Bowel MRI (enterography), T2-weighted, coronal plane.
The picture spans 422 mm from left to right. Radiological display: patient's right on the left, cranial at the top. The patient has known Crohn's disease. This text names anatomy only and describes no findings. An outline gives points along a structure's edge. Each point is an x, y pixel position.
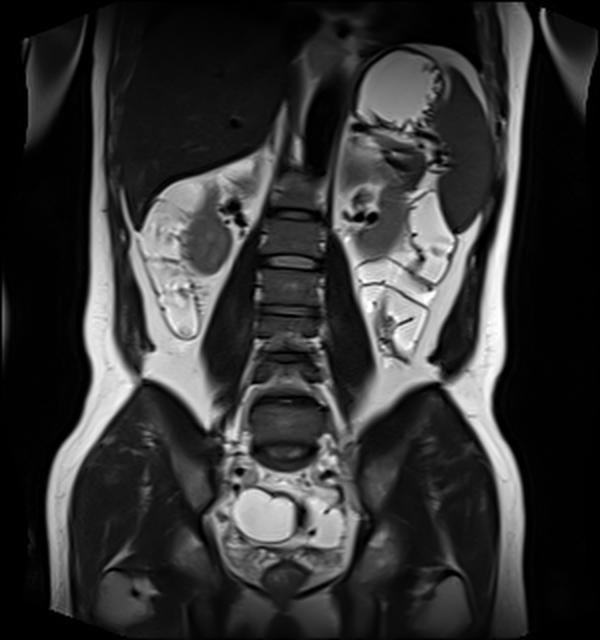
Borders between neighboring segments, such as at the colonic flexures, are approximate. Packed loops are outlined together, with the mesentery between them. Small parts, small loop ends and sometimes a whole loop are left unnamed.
This slice shows the stomach on the patient's left, the duodenum on the patient's right, the small intestine on the patient's left, the ascending colon on the patient's right, the descending colon on the patient's left, the sigmoid colon on both sides of the midline and the rectum.
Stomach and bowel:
- Stomach: outline 396,46 409,46 429,54 439,64 445,80 445,89 435,104 429,125 411,137 366,127 352,115 352,98 360,72 376,56
- Duodenum: outline 248,158 253,160 251,169 234,175 231,178 233,183 227,186 229,201 223,204 221,211 231,214 233,223 226,227 214,215 216,200 222,197 218,189 218,176 232,162
- Small intestine: outline 396,248 417,250 419,265 411,273 437,290 437,299 429,306 427,329 421,334 409,363 402,363 394,353 394,328 398,322 395,319 384,321 377,303 373,311 362,311 358,305 358,266 374,258 385,258
- Ascending colon: outline 186,176 197,178 205,188 203,205 181,234 181,265 195,286 201,327 195,339 180,341 170,333 158,309 136,245 136,230 156,192 172,180
- Descending colon: outline 376,304 384,322 397,322 393,328 393,353 397,354 402,364 409,365 393,369 384,367 372,333 372,322 376,316 368,313 376,309; outline 422,186 437,190 443,215 459,240 451,267 439,285 426,283 412,273 420,265 420,254 406,243 410,194
- Sigmoid colon: outline 248,486 287,492 304,500 306,496 319,496 330,506 341,508 347,524 341,545 335,549 318,549 310,543 307,535 292,535 283,543 256,543 244,537 232,521 230,508 238,492
- Rectum: outline 278,562 299,564 307,572 305,583 289,595 272,591 262,581 264,572